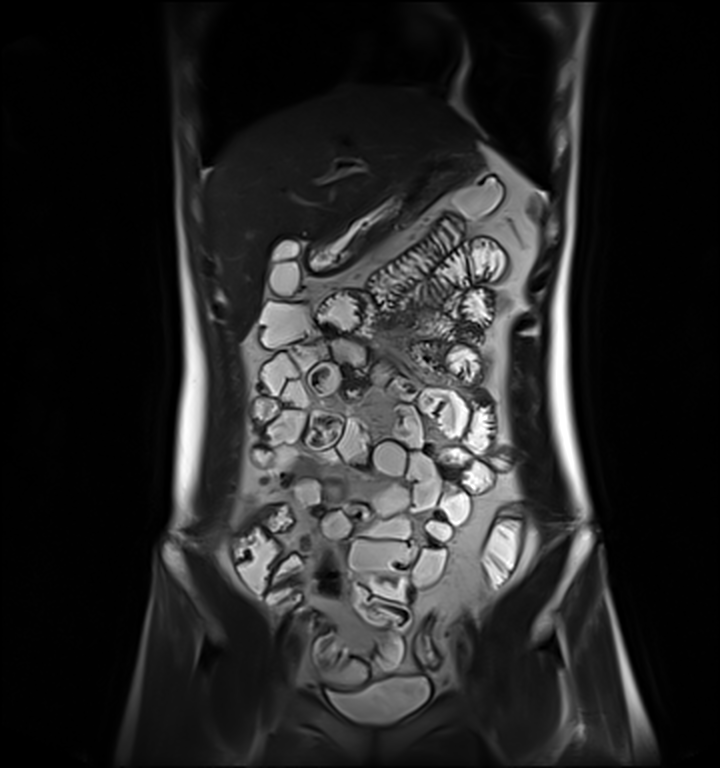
Bowel MRI (enterography), T2-weighted, coronal plane.
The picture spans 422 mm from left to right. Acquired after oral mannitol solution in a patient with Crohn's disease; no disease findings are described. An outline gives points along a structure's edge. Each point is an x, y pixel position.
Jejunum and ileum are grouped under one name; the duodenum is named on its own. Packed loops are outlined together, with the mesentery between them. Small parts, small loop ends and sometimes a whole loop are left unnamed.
Seen on this image: the stomach on both sides of the midline, the small intestine on both sides of the midline, the cecum to the right of the midline, the transverse colon on both sides of the midline and the sigmoid colon to the left of the midline.
Stomach: outline 466,144 475,144 485,158 485,167 475,179 438,199 407,227 383,237 366,237 361,253 341,271 325,277 306,271 302,254 312,238 341,232 350,220 395,192 422,160.
The small intestine appears in 2 parts: outline 444,212 461,218 465,224 466,238 489,236 501,244 509,258 507,277 493,286 499,296 499,309 483,336 479,351 489,364 483,378 483,387 495,402 499,439 511,446 515,461 509,471 497,478 489,491 473,498 469,519 455,530 447,544 449,557 441,579 417,594 411,608 413,621 405,634 407,651 401,667 393,675 372,681 361,689 340,691 322,681 310,655 312,636 304,633 289,613 280,613 260,599 268,591 266,582 270,570 282,553 280,542 254,517 260,506 270,502 285,502 291,506 295,514 295,525 287,533 280,535 279,541 283,544 283,549 289,552 300,549 302,538 309,540 307,549 301,552 305,556 305,565 301,572 303,599 306,606 323,612 327,619 335,624 337,641 352,652 367,656 380,632 364,623 350,605 350,580 344,544 326,539 320,533 316,518 310,515 292,492 282,487 273,473 256,467 250,461 250,448 256,441 250,421 250,404 254,397 256,376 262,362 274,352 315,340 320,335 320,328 314,319 314,310 326,296 342,288 363,286 366,278 376,268 415,244 430,229 432,222, not counting the area inside outline 380,332 397,332 403,338 409,357 433,381 418,385 408,373 406,362 397,353 374,351 372,342, outline 452,382 457,382 461,386 461,389 463,391 460,391 459,389 456,389 455,387 452,387, outline 372,384 395,396 393,431 377,441 361,419 332,411 326,405 326,400 334,396 355,402, outline 318,462 326,466 345,464 364,474 381,476 387,483 367,501 344,499 337,481 324,481 316,473 and outline 414,518 423,518 421,522 423,539 421,541 418,541 414,533; outline 324,556 333,558 341,574 343,591 339,597 324,597 316,591 314,570.
The cecum occupies outline 250,516 279,542 279,557 267,572 267,591 261,597 252,597 242,587 232,573 228,557 230,534.
The transverse colon appears in 2 parts: outline 266,300 307,300 317,333 273,351 262,349 256,341 256,320; outline 486,174 497,174 505,184 505,199 489,217 468,221 448,209 448,196 454,190.
The sigmoid colon appears in 2 parts: outline 430,610 441,614 437,647 443,663 437,671 424,671 412,659 412,638; outline 510,502 525,506 525,545 513,575 499,589 490,589 480,567 480,546 496,510.